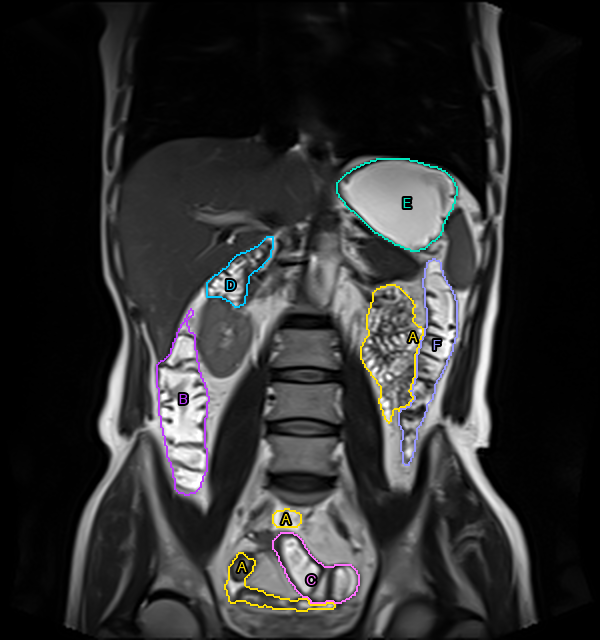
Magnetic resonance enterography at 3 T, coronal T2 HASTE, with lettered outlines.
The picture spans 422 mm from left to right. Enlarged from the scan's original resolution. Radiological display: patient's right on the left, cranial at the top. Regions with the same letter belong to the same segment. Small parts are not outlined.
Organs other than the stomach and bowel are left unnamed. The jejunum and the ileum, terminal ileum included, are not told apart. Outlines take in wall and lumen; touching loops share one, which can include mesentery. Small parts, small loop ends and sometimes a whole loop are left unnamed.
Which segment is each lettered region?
A: small intestine
B: ascending colon
C: sigmoid colon
D: duodenum
E: stomach
F: descending colon